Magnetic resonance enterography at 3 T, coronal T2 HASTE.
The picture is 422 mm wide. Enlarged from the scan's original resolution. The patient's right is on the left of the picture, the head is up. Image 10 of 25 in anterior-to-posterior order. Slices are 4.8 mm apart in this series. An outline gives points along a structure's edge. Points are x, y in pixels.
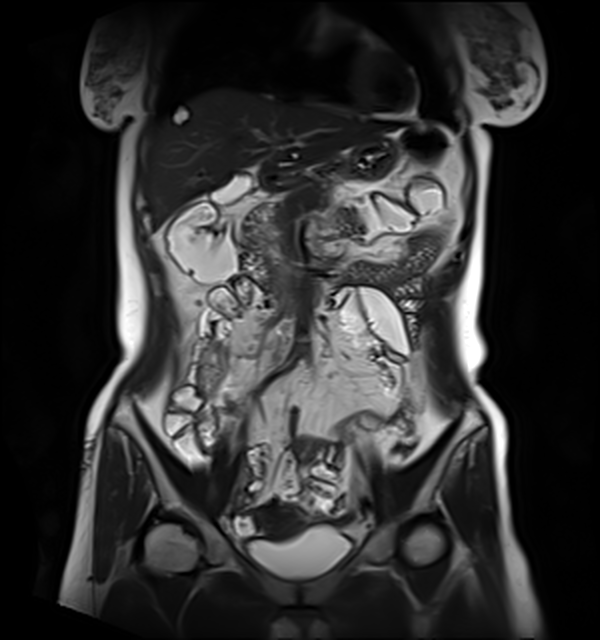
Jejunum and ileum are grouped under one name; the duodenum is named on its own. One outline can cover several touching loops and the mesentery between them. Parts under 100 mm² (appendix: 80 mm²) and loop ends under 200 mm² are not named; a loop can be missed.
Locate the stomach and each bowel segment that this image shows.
This slice shows the stomach, the duodenum to the left of the midline, the small intestine on both sides of the midline, the transverse colon on both sides of the midline and the sigmoid colon to the left of the midline.
Stomach: outline (380, 134) (389, 134) (397, 144) (397, 163) (383, 179) (339, 183) (308, 181) (295, 189) (273, 193) (256, 185) (258, 168) (270, 158) (295, 158) (298, 162) (311, 164) (347, 154).
Duodenum: outline (342, 206) (353, 208) (363, 224) (363, 233) (353, 241) (344, 239) (336, 231) (338, 224) (332, 219) (332, 214).
The small intestine lies in 4 separate regions: outline (262, 202) (273, 204) (271, 219) (261, 229) (265, 234) (263, 249) (275, 264) (275, 309) (264, 311) (248, 307) (241, 317) (233, 320) (231, 333) (223, 343) (227, 348) (225, 373) (229, 372) (227, 375) (233, 380) (231, 397) (227, 401) (237, 406) (237, 413) (219, 412) (215, 445) (203, 461) (190, 463) (174, 449) (172, 438) (162, 427) (164, 406) (170, 390) (184, 381) (192, 359) (192, 346) (198, 339) (196, 322) (206, 307) (208, 290) (220, 284) (227, 286) (240, 273) (242, 218), minus the area inside outline (220, 380) (221, 385) (219, 386) (219, 397) (221, 398) (221, 401) (216, 403) (212, 399) (211, 405) (206, 407) (206, 404) (208, 403) (208, 394) (212, 393) (214, 386); outline (256, 444) (267, 444) (269, 451) (265, 458) (263, 489) (247, 510) (253, 518) (255, 531) (251, 535) (238, 535) (232, 520) (242, 511) (238, 505) (238, 496) (250, 481) (250, 470) (244, 452); outline (406, 392) (411, 392) (417, 402) (417, 417) (411, 420) (413, 431) (390, 433) (383, 429) (354, 429) (353, 445) (345, 452) (345, 465) (337, 482) (339, 497) (329, 515) (306, 513) (297, 505) (274, 497) (278, 458) (294, 438) (311, 436) (337, 442) (340, 438) (334, 433) (334, 428) (340, 422) (362, 410) (373, 410) (378, 416) (389, 418) (396, 413) (396, 406); outline (430, 226) (441, 226) (447, 237) (441, 253) (427, 270) (429, 283) (419, 314) (421, 329) (415, 349) (403, 364) (399, 391) (386, 395) (378, 379) (380, 368) (366, 357) (368, 336) (365, 333) (346, 333) (338, 321) (338, 312) (326, 309) (324, 296) (330, 291) (330, 284) (324, 281) (324, 276) (328, 270) (343, 270) (356, 260) (389, 264) (406, 253) (406, 240) (410, 236).
The transverse colon lies in 2 separate regions: outline (208, 198) (219, 210) (218, 228) (223, 228) (226, 220) (233, 222) (233, 237) (241, 244) (241, 251) (235, 277) (202, 285) (180, 271) (172, 261) (164, 245) (164, 232) (182, 210); outline (408, 128) (437, 128) (447, 138) (441, 159) (427, 170) (445, 188) (445, 207) (437, 213) (420, 217) (415, 227) (405, 235) (382, 235) (368, 245) (366, 216) (353, 205) (346, 205) (346, 200) (368, 192) (383, 192) (392, 198) (404, 199) (404, 186) (408, 180) (414, 174) (426, 171) (425, 167) (408, 163) (400, 145) (400, 136).
The sigmoid colon appears in 2 parts: outline (342, 494) (345, 505) (355, 512) (355, 519) (347, 525) (338, 523) (330, 515) (336, 500); outline (412, 420) (415, 422) (415, 433) (419, 438) (419, 443) (405, 459) (394, 461) (388, 455) (394, 443) (388, 432) (390, 434) (411, 434) (414, 431).